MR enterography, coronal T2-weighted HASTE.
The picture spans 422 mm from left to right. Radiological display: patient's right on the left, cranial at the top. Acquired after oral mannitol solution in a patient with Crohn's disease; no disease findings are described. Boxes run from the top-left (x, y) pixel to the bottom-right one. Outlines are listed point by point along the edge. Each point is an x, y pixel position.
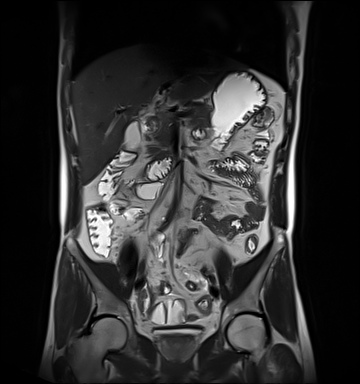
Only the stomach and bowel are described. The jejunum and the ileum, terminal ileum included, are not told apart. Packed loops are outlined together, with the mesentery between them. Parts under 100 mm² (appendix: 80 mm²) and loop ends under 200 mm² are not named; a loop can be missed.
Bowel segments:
- Stomach: box (143, 116) to (158, 132); box (209, 71) to (267, 151)
- Duodenum: outline 145,117 146,117 144,118 143,122 142,123 142,125 143,126 144,130 146,132 146,133 142,133 139,129 139,126 140,125 139,121; box (142, 156) to (175, 181); box (190, 127) to (206, 141)
- Small intestine: outline 121,179 124,181 136,180 138,182 144,180 150,182 163,181 164,183 160,194 154,199 145,200 135,196 130,199 132,206 139,206 144,211 145,215 141,221 131,223 121,215 114,215 109,211 108,201 115,194; outline 162,280 167,281 171,286 171,297 183,299 185,301 186,313 196,315 198,317 196,319 177,325 158,325 149,319 144,318 139,308 138,293 146,282 153,293 153,303 165,301 170,297 159,294 157,288; box (150, 232) to (165, 261); outline 203,267 207,269 211,276 211,283 208,289 199,289 195,291 189,290 185,286 186,281 200,276 200,270; outline 234,151 247,156 252,163 252,168 259,174 258,184 263,193 265,211 257,228 238,233 231,240 227,240 212,232 202,222 194,220 192,213 198,197 204,196 215,201 211,213 218,220 227,215 242,217 246,213 245,204 252,199 247,190 237,185 230,179 211,173 207,168 208,161 223,159; box (194, 295) to (213, 316)
- Ascending colon: box (85, 202) to (113, 258)
- Transverse colon: outline 135,120 139,123 137,128 141,136 137,146 138,156 132,164 123,170 114,194 106,201 97,192 98,181 108,163 124,145 124,132 129,123; outline 265,106 271,108 274,112 274,120 267,128 271,137 268,146 269,153 263,165 259,166 252,162 247,153 253,149 252,143 257,131 251,124 252,118
- Descending colon: box (245, 234) to (258, 253)
- Sigmoid colon: outline 189,228 195,228 198,231 192,237 190,244 185,251 179,257 177,257 176,253 180,244 180,233